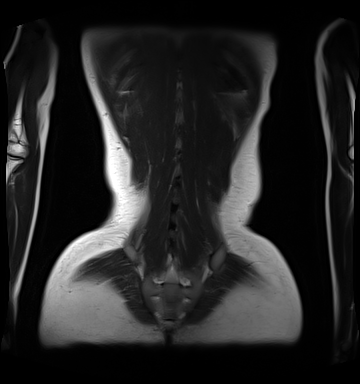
Bowel MRI (enterography), T2-weighted, coronal plane.
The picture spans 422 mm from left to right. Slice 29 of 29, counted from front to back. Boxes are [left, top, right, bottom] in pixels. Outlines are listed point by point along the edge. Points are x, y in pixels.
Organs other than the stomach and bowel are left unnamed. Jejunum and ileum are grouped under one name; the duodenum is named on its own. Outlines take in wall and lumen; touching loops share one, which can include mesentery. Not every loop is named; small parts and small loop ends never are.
None of the segments from stomach to rectum is seen here.